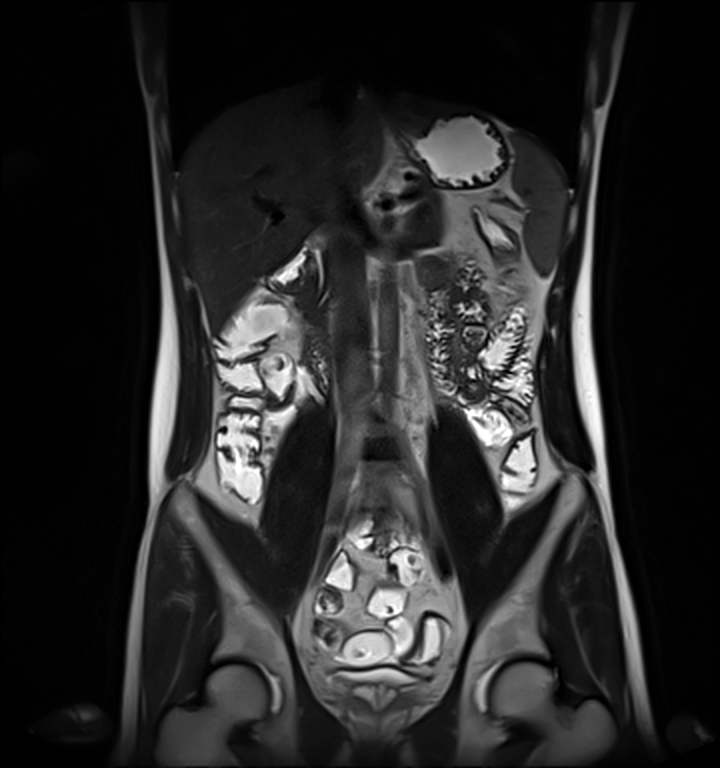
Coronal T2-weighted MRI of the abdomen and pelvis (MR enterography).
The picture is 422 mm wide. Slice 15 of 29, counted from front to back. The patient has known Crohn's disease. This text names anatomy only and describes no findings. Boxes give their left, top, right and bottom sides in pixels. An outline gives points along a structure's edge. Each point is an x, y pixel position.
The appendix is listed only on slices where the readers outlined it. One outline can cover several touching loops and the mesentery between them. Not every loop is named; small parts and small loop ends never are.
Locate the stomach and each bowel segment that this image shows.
This slice shows the stomach to the left of the midline, the duodenum to the right of the midline, the small intestine on both sides of the midline, the ascending colon to the right of the midline, the descending colon to the left of the midline and the sigmoid colon.
The stomach lies at box left=410, top=114, right=509, bottom=189.
Duodenum, 2 separate parts: outline (302, 244) (307, 244) (313, 254) (303, 279) (289, 293) (268, 289) (264, 285) (266, 274) (285, 262); box left=302, top=322, right=329, bottom=387.
Small intestine, 3 separate parts: outline (270, 352) (283, 352) (305, 368) (313, 376) (319, 393) (325, 397) (319, 401) (306, 399) (297, 408) (293, 419) (266, 439) (262, 435) (266, 382) (258, 360); outline (366, 520) (373, 522) (373, 531) (382, 544) (390, 536) (397, 536) (423, 554) (421, 577) (407, 590) (403, 612) (412, 626) (420, 614) (421, 619) (401, 663) (348, 669) (316, 645) (312, 637) (312, 602) (336, 552) (345, 550) (357, 566) (357, 581) (351, 591) (343, 594) (343, 607) (335, 617) (346, 634) (386, 627) (364, 609) (370, 592) (386, 577) (386, 558) (371, 549) (358, 549) (346, 537) (348, 530); box left=416, top=252, right=535, bottom=447.
The ascending colon lies at outline (258, 284) (289, 298) (293, 327) (283, 337) (274, 337) (257, 358) (259, 375) (265, 384) (259, 432) (259, 461) (265, 481) (259, 501) (246, 505) (224, 491) (216, 479) (214, 432) (226, 396) (216, 379) (210, 338).
The descending colon appears in 2 parts: outline (474, 208) (503, 222) (517, 234) (519, 269) (513, 279) (504, 277) (478, 235) (472, 215); outline (532, 428) (535, 430) (535, 453) (539, 465) (537, 481) (526, 497) (523, 491) (502, 487) (500, 464) (514, 438).
The sigmoid colon lies at outline (426, 610) (445, 616) (451, 624) (451, 633) (443, 642) (441, 657) (433, 665) (404, 665) (402, 662) (414, 643) (422, 612).